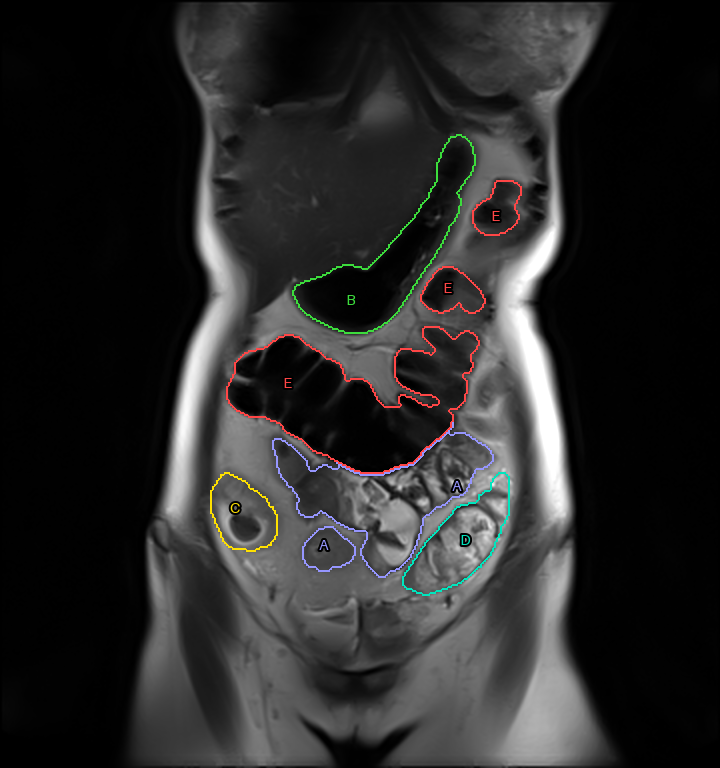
Magnetic resonance enterography at 3 T, coronal T2 HASTE, with regions outlined and lettered.
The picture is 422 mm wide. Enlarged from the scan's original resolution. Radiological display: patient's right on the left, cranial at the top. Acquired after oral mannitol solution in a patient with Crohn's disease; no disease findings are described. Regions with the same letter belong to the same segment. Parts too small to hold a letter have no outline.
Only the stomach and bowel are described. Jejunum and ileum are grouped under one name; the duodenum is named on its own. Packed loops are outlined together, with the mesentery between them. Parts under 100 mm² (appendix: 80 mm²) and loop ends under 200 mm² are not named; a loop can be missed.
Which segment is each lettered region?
A: small intestine
B: stomach
C: cecum
D: sigmoid colon
E: transverse colon